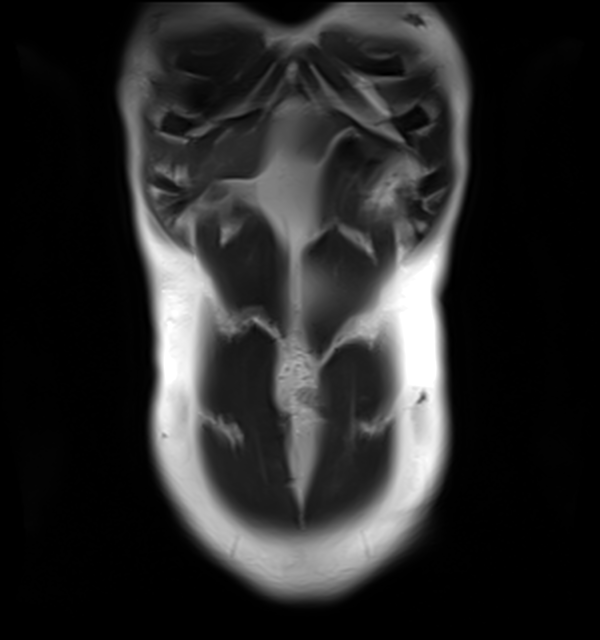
Coronal T2-weighted single-shot (HASTE) MR enterography.
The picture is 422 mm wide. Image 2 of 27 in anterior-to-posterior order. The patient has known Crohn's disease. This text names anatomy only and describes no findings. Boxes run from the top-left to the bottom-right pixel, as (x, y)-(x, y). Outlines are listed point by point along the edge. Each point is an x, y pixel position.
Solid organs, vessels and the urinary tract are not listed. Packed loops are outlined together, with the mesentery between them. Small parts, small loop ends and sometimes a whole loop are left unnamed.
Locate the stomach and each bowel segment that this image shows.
The slice passes through the stomach.
Stomach: box (322, 132)-(387, 213).